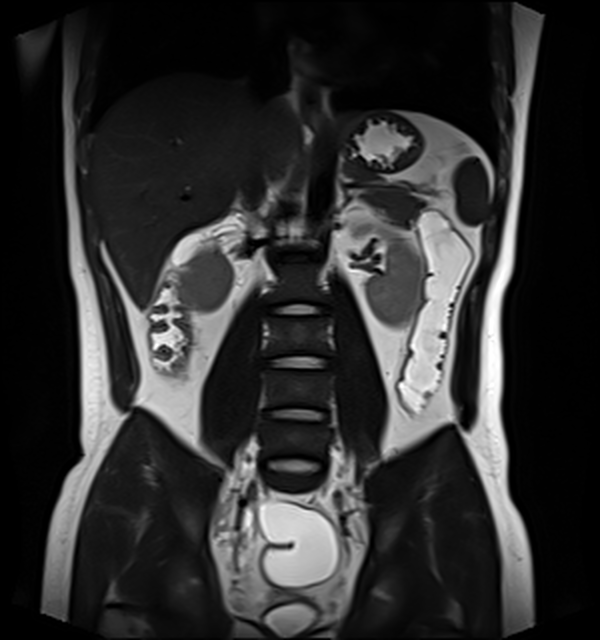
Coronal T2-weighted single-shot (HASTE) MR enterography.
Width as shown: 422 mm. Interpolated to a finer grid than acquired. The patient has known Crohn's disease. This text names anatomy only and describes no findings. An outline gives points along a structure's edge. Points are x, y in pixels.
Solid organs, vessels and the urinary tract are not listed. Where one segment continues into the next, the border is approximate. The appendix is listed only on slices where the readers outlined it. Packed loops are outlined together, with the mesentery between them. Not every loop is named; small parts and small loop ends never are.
The slice passes through the stomach on the patient's left, the duodenum on the patient's right, the ascending colon on the patient's right, the descending colon on the patient's left, the sigmoid colon and the rectum.
{"stomach": "outline (382, 112) (407, 118) (425, 138) (421, 157) (397, 173) (378, 173) (346, 159) (348, 136) (366, 116)", "duodenum": "outline (232, 210) (241, 210) (249, 220) (241, 243) (233, 250) (235, 259) (241, 262) (245, 276) (245, 283) (241, 287) (236, 287) (236, 270) (220, 251) (212, 233) (214, 224)", "ascending colon": "outline (206, 228) (211, 228) (211, 243) (177, 270) (179, 297) (193, 326) (193, 345) (187, 367) (181, 377) (160, 375) (150, 363) (146, 314) (164, 272) (170, 267) (168, 256) (176, 242) (190, 232)", "descending colon": "outline (426, 208) (441, 210) (453, 222) (473, 248) (473, 263) (455, 300) (441, 383) (419, 415) (406, 417) (398, 411) (394, 384) (406, 355) (408, 334) (422, 303) (424, 256) (416, 237) (416, 218)", "sigmoid colon": "outline (266, 498) (291, 500) (307, 506) (307, 515) (299, 526) (299, 543) (274, 545) (264, 541) (256, 529) (254, 510)", "rectum": "outline (308, 508) (321, 510) (333, 522) (339, 540) (339, 567) (325, 583) (295, 590) (296, 594) (309, 598) (321, 608) (321, 617) (305, 633) (293, 639) (280, 639) (260, 621) (260, 614) (276, 601) (278, 594) (260, 575) (258, 556) (266, 544) (299, 544) (300, 526) (308, 515)"}